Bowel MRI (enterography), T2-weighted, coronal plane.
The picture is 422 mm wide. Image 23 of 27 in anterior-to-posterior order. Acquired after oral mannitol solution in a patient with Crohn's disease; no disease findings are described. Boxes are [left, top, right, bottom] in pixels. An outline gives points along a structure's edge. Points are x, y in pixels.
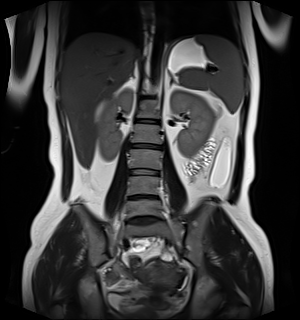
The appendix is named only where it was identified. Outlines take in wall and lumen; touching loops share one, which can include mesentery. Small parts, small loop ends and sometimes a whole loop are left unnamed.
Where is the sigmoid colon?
Box [127, 255, 142, 268].
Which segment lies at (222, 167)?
Descending colon.
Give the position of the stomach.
Box [167, 37, 209, 75].
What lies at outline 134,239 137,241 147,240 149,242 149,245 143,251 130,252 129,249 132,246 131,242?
Jejunum/ileum.
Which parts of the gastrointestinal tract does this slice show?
This slice shows the stomach on the patient's left, the jejunum/ileum on both sides of the midline, the descending colon on the patient's left and the sigmoid colon.